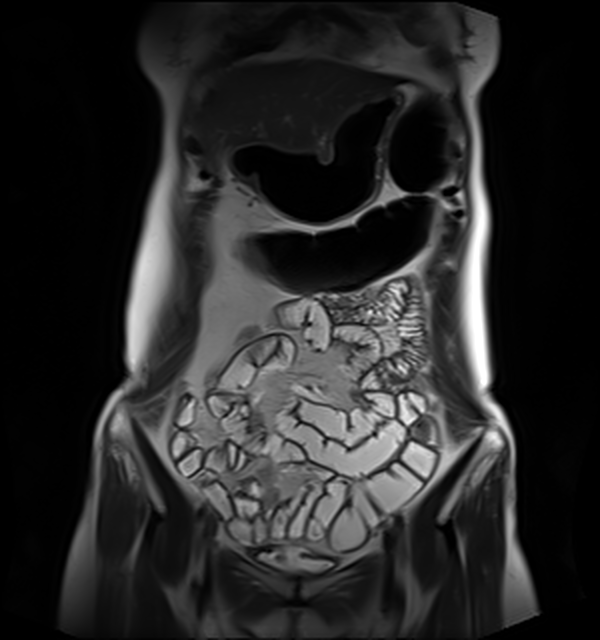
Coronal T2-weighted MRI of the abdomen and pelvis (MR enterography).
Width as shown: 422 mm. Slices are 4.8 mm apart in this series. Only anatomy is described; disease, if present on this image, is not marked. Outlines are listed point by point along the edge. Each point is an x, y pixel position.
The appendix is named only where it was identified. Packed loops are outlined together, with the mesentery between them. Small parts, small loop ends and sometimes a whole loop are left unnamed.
Seen on this image: the stomach on both sides of the midline, the small intestine on both sides of the midline, the transverse colon and the sigmoid colon on the patient's left.
{"stomach": "outline 392,90 401,90 405,94 405,105 397,112 387,132 383,152 385,177 379,193 357,213 325,225 298,223 276,211 232,173 230,156 248,144 323,150 330,130 354,106", "small intestine": "outline 398,276 413,276 421,290 425,365 407,385 427,396 427,411 407,428 407,439 383,467 353,484 349,499 333,516 323,539 282,539 263,545 238,543 226,533 222,518 200,488 178,473 168,455 172,414 178,398 189,392 197,400 195,419 189,426 197,443 204,450 221,446 226,434 204,405 204,396 208,386 240,347 238,334 246,326 257,326 262,334 283,332 291,336 297,346 295,359 285,371 262,369 247,388 253,400 253,411 268,432 274,431 276,412 292,399 292,384 319,386 326,404 351,410 358,402 352,397 356,384 346,365 348,346 334,341 325,351 314,351 306,343 301,329 288,329 276,323 274,306 302,296 321,298 330,292 344,296 365,294 368,300 373,300 388,280, minus the area inside outline 386,324 395,324 395,333 399,338 399,349 391,355 384,355 384,344 376,331 378,326 and outline 258,458 265,458 273,462 282,476 299,472 303,476 303,481 297,491 284,497 275,487 266,485 274,483 274,466 271,463 268,463 265,469 260,469 257,472 263,483 257,477 248,475 240,479 230,491 220,481 220,476 224,472 241,472", "transverse colon": "outline 422,96 437,98 445,114 445,157 449,169 445,179 431,192 437,200 437,207 429,241 409,263 357,291 320,291 302,295 278,287 244,261 242,246 250,234 276,230 317,232 347,226 368,208 401,198 404,192 392,181 386,163 388,138 396,120", "sigmoid colon": "outline 426,414 435,418 441,438 441,459 433,477 411,501 384,517 363,547 351,553 332,551 326,543 326,532 334,516 350,499 360,480 396,457 408,439 408,428"}